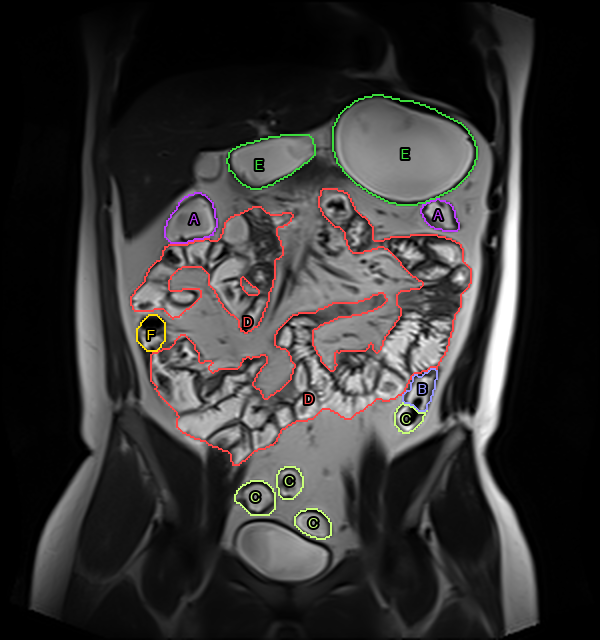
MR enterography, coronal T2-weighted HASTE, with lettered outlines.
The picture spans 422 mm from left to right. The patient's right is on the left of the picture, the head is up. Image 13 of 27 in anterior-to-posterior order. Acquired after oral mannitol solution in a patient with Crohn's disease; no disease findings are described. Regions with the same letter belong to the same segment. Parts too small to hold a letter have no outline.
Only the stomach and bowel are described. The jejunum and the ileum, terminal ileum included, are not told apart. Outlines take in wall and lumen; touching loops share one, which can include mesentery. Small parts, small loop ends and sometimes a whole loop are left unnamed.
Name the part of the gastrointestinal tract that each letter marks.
A: transverse colon
B: descending colon
C: sigmoid colon
D: small bowel
E: stomach
F: ascending colon